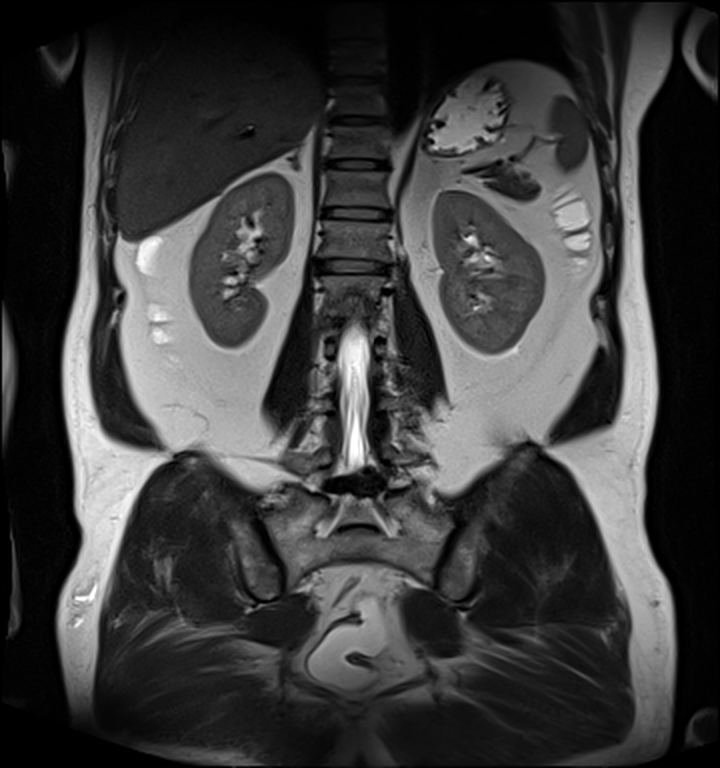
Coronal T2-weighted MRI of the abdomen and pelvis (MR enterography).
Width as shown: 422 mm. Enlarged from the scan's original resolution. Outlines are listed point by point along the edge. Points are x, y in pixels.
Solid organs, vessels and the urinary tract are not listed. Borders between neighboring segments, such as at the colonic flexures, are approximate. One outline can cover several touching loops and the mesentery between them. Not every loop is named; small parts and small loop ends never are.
Seen on this image: the stomach to the left of the midline, the ascending colon to the right of the midline, the descending colon to the left of the midline, the sigmoid colon and the rectum.
The stomach is seen at outline (470, 74) (493, 74) (505, 86) (511, 109) (503, 139) (495, 147) (478, 149) (467, 157) (434, 157) (422, 145) (426, 120).
Ascending colon, 2 separate parts: outline (148, 232) (155, 232) (163, 238) (163, 243) (159, 244) (161, 249) (149, 262) (153, 272) (151, 277) (139, 271) (136, 273) (132, 263) (138, 240); outline (150, 302) (163, 304) (173, 314) (173, 335) (171, 343) (165, 347) (150, 343) (150, 322) (146, 317) (146, 304).
The descending colon occupies outline (566, 178) (581, 192) (593, 212) (591, 233) (595, 238) (595, 263) (577, 273) (558, 237) (560, 230) (552, 227) (552, 218) (544, 209) (544, 196).
The sigmoid colon occupies outline (360, 590) (371, 590) (379, 594) (385, 613) (358, 615) (352, 611) (352, 598).
The rectum is seen at outline (348, 614) (385, 614) (389, 638) (379, 655) (369, 656) (377, 679) (359, 693) (346, 693) (318, 683) (304, 671) (304, 654) (328, 635) (328, 626).